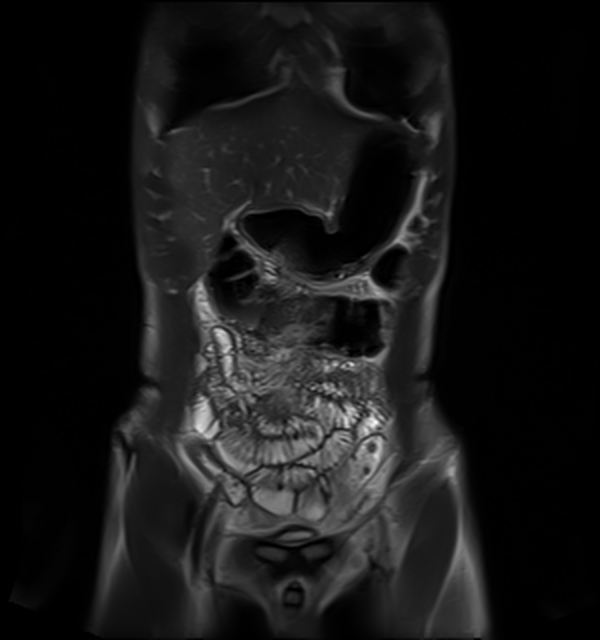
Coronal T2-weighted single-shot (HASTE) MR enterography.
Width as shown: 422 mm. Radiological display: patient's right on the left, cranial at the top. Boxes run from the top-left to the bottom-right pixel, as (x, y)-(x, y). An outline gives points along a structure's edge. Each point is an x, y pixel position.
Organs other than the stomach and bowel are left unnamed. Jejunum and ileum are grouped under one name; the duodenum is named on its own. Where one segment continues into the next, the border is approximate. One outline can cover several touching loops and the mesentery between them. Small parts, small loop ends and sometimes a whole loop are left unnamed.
Seen on this image: the stomach on both sides of the midline, the jejunum/ileum on both sides of the midline, the transverse colon on both sides of the midline and the sigmoid colon on the patient's left.
The stomach occupies outline (380, 126) (405, 128) (421, 167) (411, 209) (401, 222) (397, 235) (369, 260) (365, 271) (341, 281) (316, 281) (292, 271) (281, 255) (256, 247) (238, 231) (234, 218) (246, 204) (260, 210) (295, 208) (329, 220) (346, 191) (362, 140).
The jejunum/ileum appears in 2 parts: outline (216, 324) (238, 332) (263, 334) (267, 336) (267, 343) (276, 350) (292, 344) (317, 346) (318, 356) (345, 356) (377, 366) (391, 415) (379, 431) (364, 435) (331, 474) (333, 493) (323, 517) (310, 521) (294, 513) (274, 519) (265, 527) (256, 525) (250, 517) (250, 508) (232, 507) (224, 499) (218, 484) (204, 475) (188, 455) (188, 442) (198, 437) (190, 425) (190, 402) (196, 380) (204, 367) (200, 350) (210, 339) (210, 328), excluding the area inside outline (268, 358) (280, 362) (301, 360) (287, 378) (287, 383) (297, 396) (295, 411) (288, 411) (286, 394) (281, 389) (268, 389) (274, 379) (266, 367); outline (264, 258) (275, 258) (281, 266) (282, 276) (291, 276) (300, 286) (313, 288) (315, 295) (310, 297) (305, 293) (296, 293) (286, 297) (277, 283) (266, 283) (260, 275) (260, 262).
The transverse colon appears in 2 parts: outline (226, 228) (235, 232) (239, 245) (253, 256) (259, 281) (277, 288) (284, 300) (296, 294) (310, 298) (349, 296) (360, 300) (385, 300) (389, 305) (379, 315) (349, 334) (354, 342) (359, 342) (381, 328) (383, 349) (373, 357) (352, 357) (296, 341) (281, 333) (250, 333) (224, 323) (212, 309) (202, 280) (212, 261) (216, 238); box (370, 244)-(407, 291).
The sigmoid colon occupies outline (374, 432) (381, 432) (387, 438) (387, 451) (383, 461) (371, 479) (347, 503) (336, 505) (336, 482) (346, 467) (346, 462) (354, 453) (358, 442).